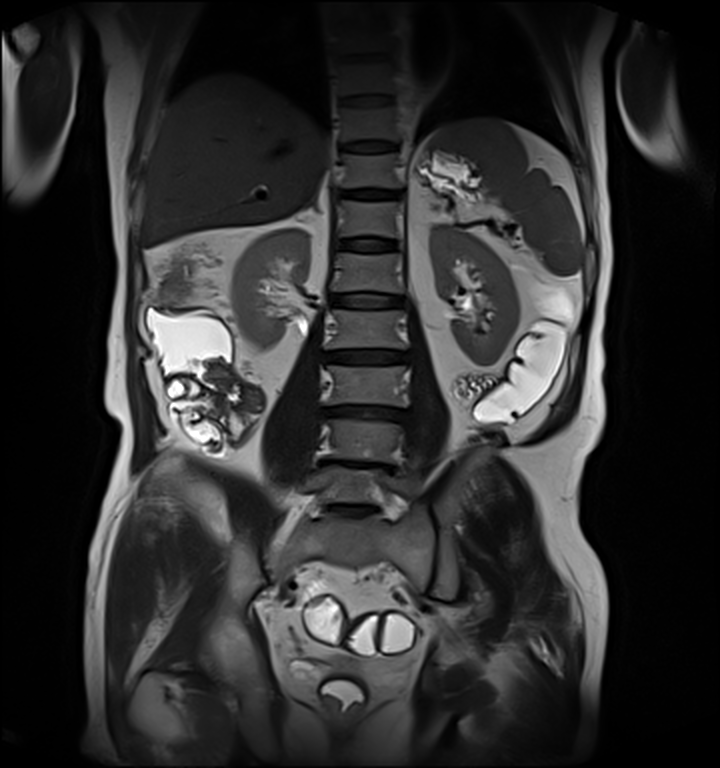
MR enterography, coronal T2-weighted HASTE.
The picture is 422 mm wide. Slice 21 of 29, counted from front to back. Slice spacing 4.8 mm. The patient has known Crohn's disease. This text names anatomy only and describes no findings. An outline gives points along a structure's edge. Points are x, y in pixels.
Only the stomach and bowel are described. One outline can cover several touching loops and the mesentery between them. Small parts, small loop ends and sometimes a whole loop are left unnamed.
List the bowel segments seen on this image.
This slice shows the stomach to the left of the midline, the small intestine on both sides of the midline, the appendix to the right of the midline, the cecum to the right of the midline, the ascending colon to the right of the midline, the descending colon to the left of the midline, the sigmoid colon and the rectum.
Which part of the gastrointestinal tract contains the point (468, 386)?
Small intestine.
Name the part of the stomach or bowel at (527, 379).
Descending colon.
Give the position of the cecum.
Outline (162, 358) (201, 362) (201, 379) (216, 388) (239, 386) (241, 392) (242, 382) (247, 380) (255, 386) (249, 409) (243, 415) (237, 411) (216, 415) (216, 396) (202, 389) (193, 379) (174, 377) (164, 385) (160, 381) (160, 368) (156, 365).
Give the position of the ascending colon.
Outline (182, 258) (191, 260) (189, 279) (195, 282) (195, 289) (183, 305) (213, 308) (225, 318) (231, 332) (233, 361) (223, 355) (201, 361) (158, 357) (152, 349) (142, 316) (148, 304) (158, 303) (160, 282).
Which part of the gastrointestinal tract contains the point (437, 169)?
Stomach.
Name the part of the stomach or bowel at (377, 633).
Sigmoid colon.